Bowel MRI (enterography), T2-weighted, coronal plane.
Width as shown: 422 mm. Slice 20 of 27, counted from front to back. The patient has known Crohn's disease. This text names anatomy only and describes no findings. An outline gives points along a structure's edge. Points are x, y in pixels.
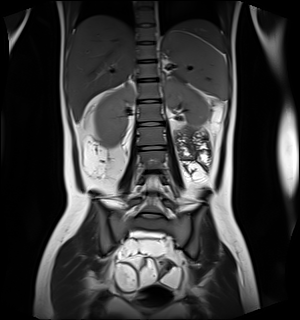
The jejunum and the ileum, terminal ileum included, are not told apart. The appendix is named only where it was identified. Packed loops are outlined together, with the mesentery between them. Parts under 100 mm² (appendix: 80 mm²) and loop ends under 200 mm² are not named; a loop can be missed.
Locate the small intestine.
Outline 134,238 166,239 166,250 162,255 154,258 157,268 157,278 154,282 141,286 132,293 123,293 118,289 114,281 115,265 117,262 116,257 121,246 127,240; outline 200,128 205,129 209,135 209,152 212,157 212,162 210,167 201,168 203,176 196,179 196,182 192,180 188,181 183,174 183,167 178,157 175,143 175,132 181,130 188,134 191,134.
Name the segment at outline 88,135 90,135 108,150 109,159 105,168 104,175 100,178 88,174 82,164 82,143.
Ascending colon.
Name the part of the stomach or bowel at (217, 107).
Descending colon.
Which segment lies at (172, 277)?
Sigmoid colon.
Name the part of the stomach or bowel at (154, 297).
Rectum.
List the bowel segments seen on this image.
The slice passes through the small intestine on both sides, the ascending colon on the right side, the descending colon on the left side, the sigmoid colon and the rectum.